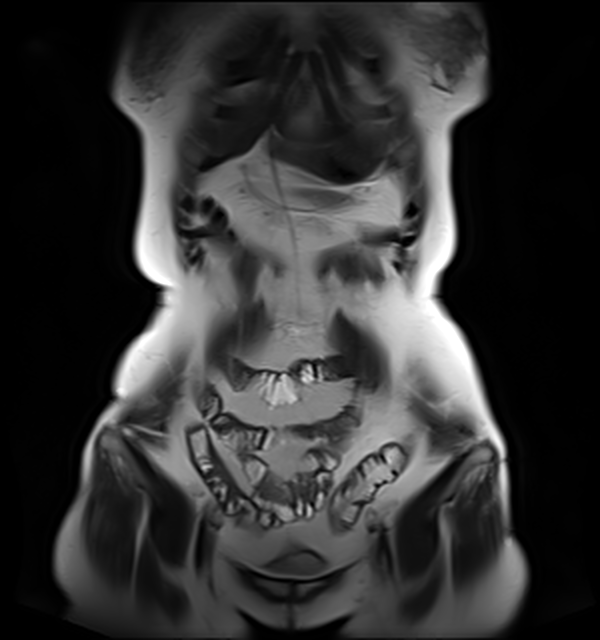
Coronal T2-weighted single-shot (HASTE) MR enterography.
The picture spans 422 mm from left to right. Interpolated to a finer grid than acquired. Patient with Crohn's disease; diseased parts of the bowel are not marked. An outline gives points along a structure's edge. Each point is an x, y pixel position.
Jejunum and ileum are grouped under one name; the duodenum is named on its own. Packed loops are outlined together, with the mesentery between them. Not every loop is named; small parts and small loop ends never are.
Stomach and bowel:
- Stomach: outline 360,130 368,134 383,130 387,134 387,147 381,152 381,161 375,169 365,179 360,177 357,181 332,183 291,163 276,161 266,147 270,134 286,142 323,148 345,142
- Small bowel: outline 222,352 227,352 232,358 239,358 250,368 267,368 276,372 283,372 300,358 323,360 328,356 348,352 367,352 373,356 379,368 379,383 361,400 361,405 365,408 365,419 351,432 351,441 345,451 341,452 341,465 331,472 333,483 327,486 327,495 321,507 316,507 309,519 298,515 284,523 281,529 270,527 265,535 260,535 253,529 236,527 234,516 222,511 216,496 206,487 196,466 190,461 186,428 192,422 205,426 213,447 223,458 229,473 239,487 251,496 254,486 248,481 244,464 236,457 232,446 218,437 218,432 208,423 210,418 204,417 196,407 196,402 204,391 204,382 209,380 221,396 224,410 233,412 242,422 275,428 273,441 267,449 249,451 265,460 269,473 279,478 280,482 291,480 299,484 294,479 296,472 313,472 318,467 306,455 306,450 317,446 320,438 302,441 290,437 284,431 284,426 311,424 333,418 352,401 354,380 344,377 337,381 320,379 317,383 302,383 297,388 297,401 289,405 270,407 260,399 259,391 234,389 220,366 214,363; outline 310,190 349,194 351,201 349,203 342,201 337,205 316,203 304,197 304,194
- Transverse colon: outline 206,196 217,202 225,212 227,223 239,243 226,245 212,233 210,218 198,207 200,200
- Sigmoid colon: outline 406,434 413,438 413,451 407,467 395,481 379,486 375,497 363,506 351,531 334,537 326,525 328,498 332,492 362,456 375,452 386,442 401,444